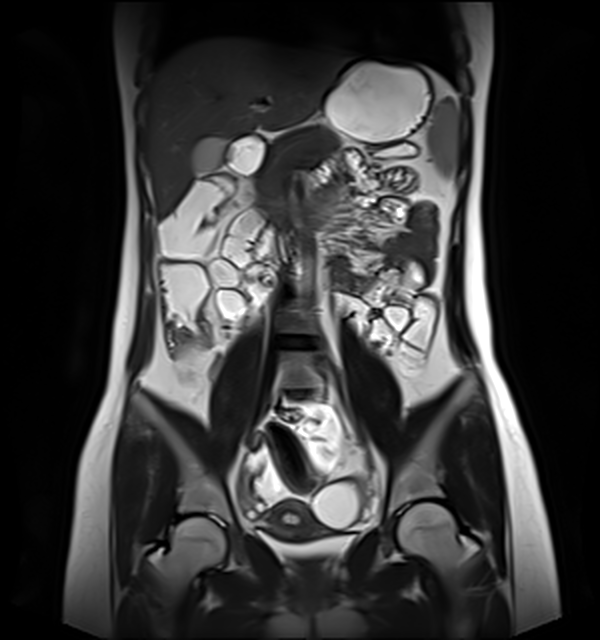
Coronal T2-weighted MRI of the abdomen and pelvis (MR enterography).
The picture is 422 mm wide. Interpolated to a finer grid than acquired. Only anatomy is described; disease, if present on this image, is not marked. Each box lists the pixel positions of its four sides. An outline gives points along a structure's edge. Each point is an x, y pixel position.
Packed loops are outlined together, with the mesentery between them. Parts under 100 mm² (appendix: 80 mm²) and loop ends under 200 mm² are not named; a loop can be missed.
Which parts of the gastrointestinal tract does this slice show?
Seen on this image: the stomach, the duodenum on both sides of the midline, the small intestine on both sides of the midline, the appendix on the patient's right, the cecum on the patient's right, the ascending colon on the patient's right, the descending colon on the patient's left and the sigmoid colon on both sides of the midline.
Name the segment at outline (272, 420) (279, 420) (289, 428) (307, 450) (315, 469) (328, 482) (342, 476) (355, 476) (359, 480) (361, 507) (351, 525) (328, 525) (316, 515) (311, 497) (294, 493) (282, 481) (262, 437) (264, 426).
Sigmoid colon.
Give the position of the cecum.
Box left=162, top=312, right=195, bottom=359.
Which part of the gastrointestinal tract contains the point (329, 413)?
Small intestine.
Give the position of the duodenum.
Box left=224, top=134, right=269, bottom=177; outline (340, 186) (347, 188) (351, 196) (355, 219) (345, 229) (332, 233) (311, 251) (300, 253) (295, 263) (284, 263) (279, 269) (262, 265) (276, 239) (276, 226) (282, 232) (294, 226) (304, 230) (323, 226) (336, 209) (334, 192).
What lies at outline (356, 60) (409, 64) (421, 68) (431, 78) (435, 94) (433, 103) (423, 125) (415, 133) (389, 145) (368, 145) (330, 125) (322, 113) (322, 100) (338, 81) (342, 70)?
Stomach.